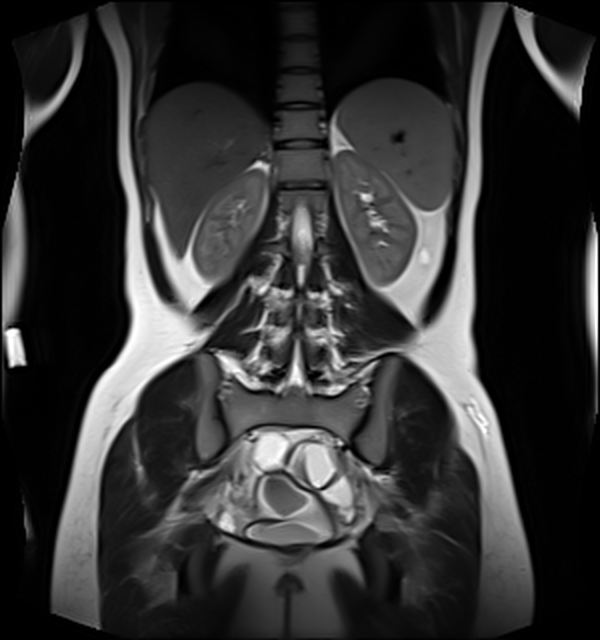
Coronal T2-weighted MRI of the abdomen and pelvis (MR enterography).
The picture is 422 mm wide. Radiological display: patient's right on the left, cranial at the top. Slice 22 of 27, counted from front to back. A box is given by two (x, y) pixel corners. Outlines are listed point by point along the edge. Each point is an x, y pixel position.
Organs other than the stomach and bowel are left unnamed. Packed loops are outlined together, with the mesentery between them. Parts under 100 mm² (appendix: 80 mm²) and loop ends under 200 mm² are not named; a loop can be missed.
Seen on this image: the sigmoid colon and the rectum.
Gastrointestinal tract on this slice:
- Sigmoid colon: outline (264, 432) (279, 432) (290, 444) (300, 440) (317, 440) (325, 444) (337, 473) (347, 476) (351, 482) (351, 505) (334, 507) (324, 503) (315, 489) (296, 483) (285, 471) (262, 471) (254, 463) (252, 452)
- Rectum: box (244, 472)-(337, 547)